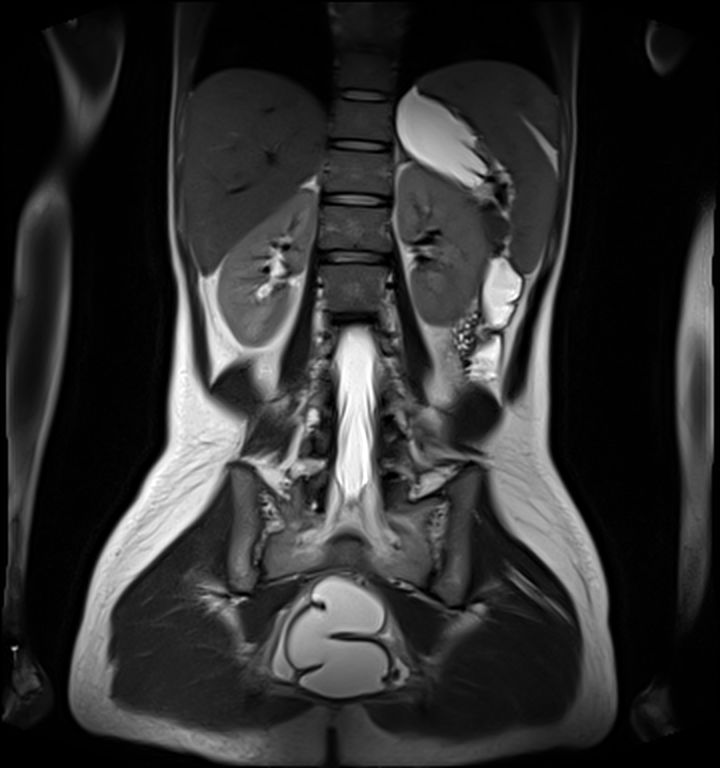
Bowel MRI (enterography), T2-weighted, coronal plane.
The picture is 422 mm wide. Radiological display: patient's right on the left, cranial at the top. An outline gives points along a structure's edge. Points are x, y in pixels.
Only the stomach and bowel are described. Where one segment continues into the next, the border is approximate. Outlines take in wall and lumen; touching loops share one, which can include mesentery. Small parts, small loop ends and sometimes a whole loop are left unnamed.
Seen on this image: the stomach on the left side, the small intestine on the left side, the descending colon on the left side, the sigmoid colon and the rectum.
Stomach: outline 408,88 419,88 443,100 471,124 479,138 477,151 489,166 479,187 468,189 442,177 400,149 394,133 394,106.
Small intestine: outline 470,310 477,310 483,335 458,355 450,347 450,330.
The descending colon occupies outline 494,254 509,258 525,278 525,291 505,328 499,375 489,383 468,383 462,377 458,356 484,335 476,308 484,264.
The sigmoid colon occupies outline 330,574 351,578 375,592 385,606 385,625 376,629 367,613 349,605 310,601 312,586.
The rectum occupies outline 308,602 349,606 367,614 376,630 383,626 375,637 393,656 391,683 383,691 351,699 328,699 296,685 294,674 282,657 280,642 292,616.